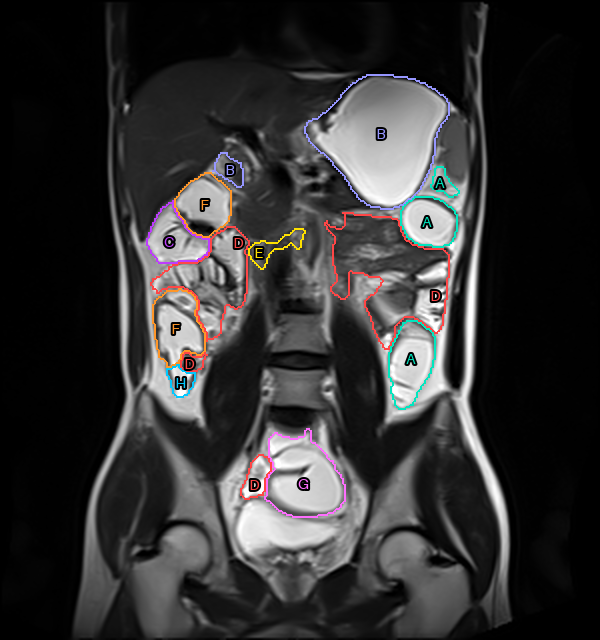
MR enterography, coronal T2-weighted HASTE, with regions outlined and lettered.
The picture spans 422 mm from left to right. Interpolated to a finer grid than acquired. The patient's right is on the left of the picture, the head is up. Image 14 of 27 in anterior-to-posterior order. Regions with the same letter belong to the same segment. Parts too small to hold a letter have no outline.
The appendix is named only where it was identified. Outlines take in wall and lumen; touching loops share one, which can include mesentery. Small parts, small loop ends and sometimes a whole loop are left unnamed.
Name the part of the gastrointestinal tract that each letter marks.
A: descending colon
B: stomach
C: transverse colon
D: small intestine
E: duodenum
F: ascending colon
G: sigmoid colon
H: cecum